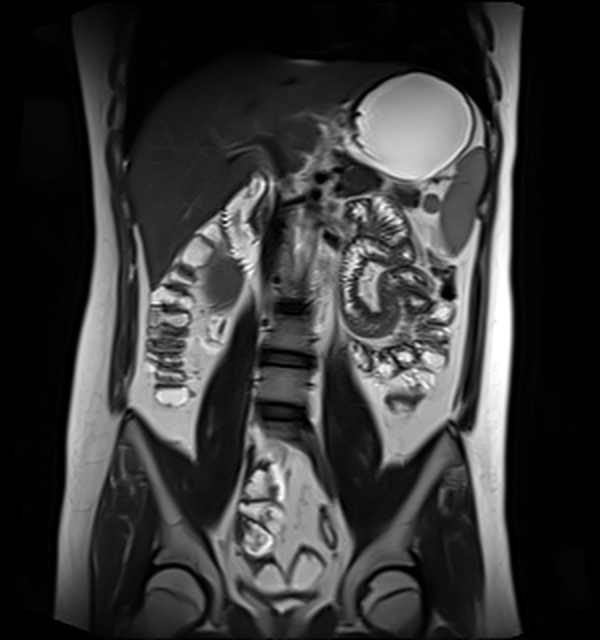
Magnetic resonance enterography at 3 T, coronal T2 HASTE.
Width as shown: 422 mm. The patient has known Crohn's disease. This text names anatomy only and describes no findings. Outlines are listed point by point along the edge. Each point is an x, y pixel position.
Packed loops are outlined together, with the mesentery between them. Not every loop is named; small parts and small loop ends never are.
This slice shows the stomach on the patient's left, the duodenum on both sides of the midline, the small intestine (jejunum and ileum) on both sides of the midline, the ascending colon on the patient's right, the descending colon on the patient's left and the sigmoid colon.
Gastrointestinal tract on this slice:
- Stomach: outline (406, 70) (427, 70) (453, 82) (465, 92) (475, 110) (475, 133) (467, 149) (447, 169) (425, 181) (400, 181) (388, 177) (352, 141) (352, 108) (360, 94) (378, 80)
- Duodenum: outline (254, 170) (263, 172) (269, 185) (253, 220) (259, 236) (257, 265) (251, 275) (246, 275) (220, 241) (216, 214) (226, 198); outline (350, 200) (359, 202) (371, 212) (371, 217) (363, 227) (342, 219) (346, 204)
- Small intestine (jejunum and ileum): outline (214, 314) (223, 316) (229, 322) (229, 335) (223, 345) (217, 349) (208, 349) (202, 345) (202, 338) (206, 337) (208, 320); outline (268, 460) (279, 462) (287, 484) (287, 493) (281, 502) (281, 529) (275, 534) (271, 553) (242, 555) (234, 539) (236, 504) (252, 470); outline (374, 194) (387, 196) (403, 210) (411, 226) (415, 265) (433, 280) (431, 295) (455, 308) (455, 317) (449, 324) (449, 361) (437, 374) (435, 385) (427, 391) (419, 387) (408, 389) (397, 379) (376, 383) (373, 377) (356, 367) (348, 351) (350, 338) (357, 338) (379, 350) (395, 344) (400, 334) (416, 337) (416, 324) (405, 317) (397, 322) (391, 335) (360, 337) (348, 329) (342, 315) (342, 254) (358, 228) (363, 228) (372, 217) (372, 212) (360, 200), excluding the area inside outline (370, 264) (377, 264) (383, 268) (375, 280) (375, 297) (377, 298) (375, 309) (370, 307) (358, 293) (358, 282)
- Ascending colon: outline (212, 218) (215, 218) (219, 230) (215, 261) (209, 267) (195, 270) (195, 281) (189, 288) (193, 296) (193, 307) (189, 310) (191, 323) (183, 338) (185, 347) (181, 369) (185, 372) (185, 385) (191, 390) (191, 397) (179, 407) (164, 407) (154, 397) (154, 384) (158, 380) (146, 367) (148, 292) (164, 283) (168, 268) (178, 261) (178, 252) (192, 234)
- Descending colon: outline (416, 390) (423, 392) (425, 397) (409, 413) (396, 413) (384, 401) (386, 394) (390, 392); outline (428, 250) (443, 260) (444, 264) (451, 264) (457, 268) (455, 270) (457, 297) (453, 301) (448, 301) (440, 295) (442, 280) (436, 277) (430, 269) (432, 262) (428, 257)
- Sigmoid colon: outline (300, 544) (315, 548) (325, 560) (325, 571) (315, 585) (305, 591) (286, 589) (273, 595) (260, 591) (254, 585) (254, 578) (244, 554) (273, 554) (281, 567) (287, 570); outline (320, 506) (325, 506) (337, 536) (337, 543) (333, 549) (330, 549) (322, 541) (318, 529) (318, 508)